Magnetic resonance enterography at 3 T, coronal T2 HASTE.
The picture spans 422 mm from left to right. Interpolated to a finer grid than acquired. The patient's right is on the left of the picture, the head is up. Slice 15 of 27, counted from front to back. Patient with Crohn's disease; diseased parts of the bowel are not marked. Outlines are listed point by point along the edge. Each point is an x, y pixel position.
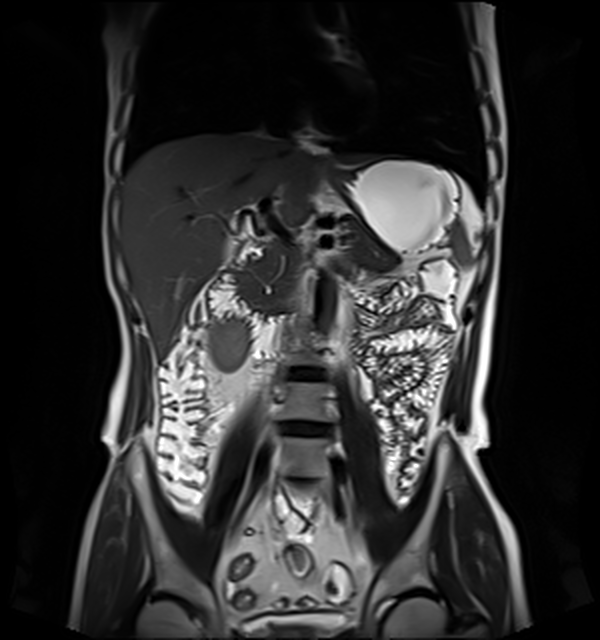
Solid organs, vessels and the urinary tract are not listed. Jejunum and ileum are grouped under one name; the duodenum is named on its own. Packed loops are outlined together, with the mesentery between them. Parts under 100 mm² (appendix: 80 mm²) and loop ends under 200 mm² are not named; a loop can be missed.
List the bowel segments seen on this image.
Seen on this image: the stomach to the left of the midline, the duodenum, the small intestine on both sides of the midline, the cecum to the right of the midline, the ascending colon to the right of the midline, the transverse colon to the right of the midline, the descending colon to the left of the midline and the sigmoid colon.
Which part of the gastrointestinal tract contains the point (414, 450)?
Descending colon.
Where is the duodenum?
Outline 246,236 263,242 265,253 261,259 244,265 237,272 241,297 252,308 266,314 295,314 293,325 284,327 281,332 281,347 273,361 252,357 248,330 239,319 218,321 208,319 206,315 204,292 210,280 228,265 240,240.
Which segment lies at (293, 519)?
Small intestine.
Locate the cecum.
Outline 162,488 193,488 196,492 205,491 203,499 197,505 178,509.
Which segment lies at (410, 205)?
Stomach.